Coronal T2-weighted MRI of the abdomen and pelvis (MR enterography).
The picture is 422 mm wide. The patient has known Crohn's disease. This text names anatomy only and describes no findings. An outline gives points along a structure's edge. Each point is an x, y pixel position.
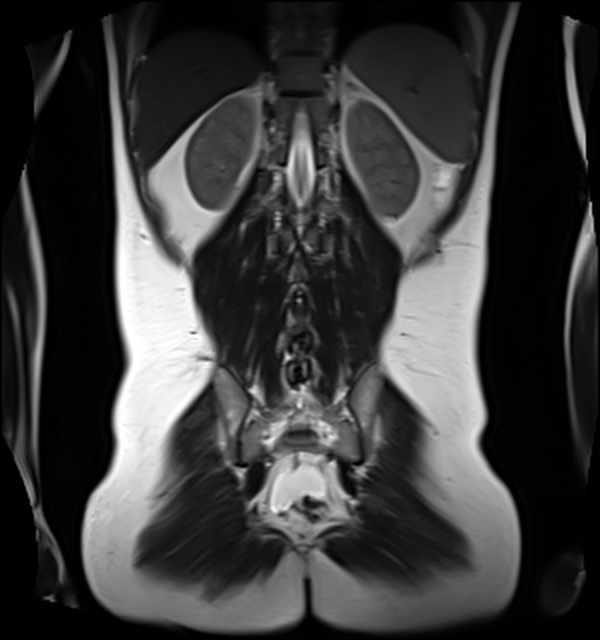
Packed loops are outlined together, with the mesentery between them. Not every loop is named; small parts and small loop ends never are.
This slice shows the descending colon on the patient's left and the rectum.
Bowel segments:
- Descending colon: outline 434,158 441,158 457,168 451,184 451,195 445,207 438,207 432,201 434,190 430,185 428,172
- Rectum: outline 302,460 317,464 327,478 327,509 315,521 310,521 299,511 274,515 266,503 266,492 274,472 281,472